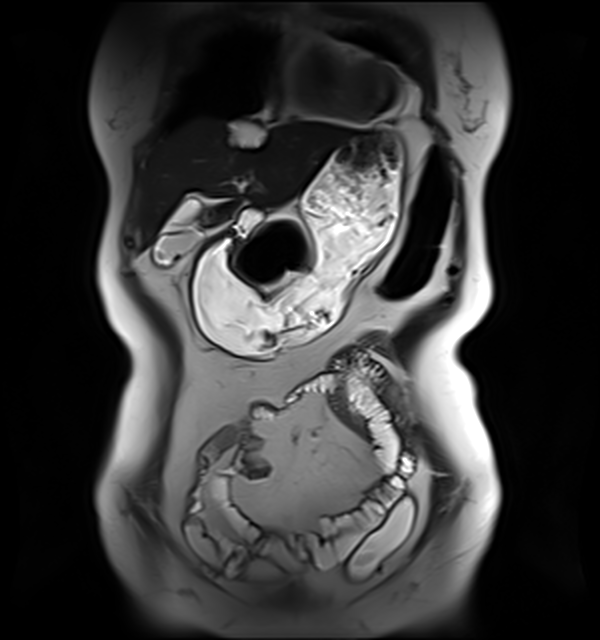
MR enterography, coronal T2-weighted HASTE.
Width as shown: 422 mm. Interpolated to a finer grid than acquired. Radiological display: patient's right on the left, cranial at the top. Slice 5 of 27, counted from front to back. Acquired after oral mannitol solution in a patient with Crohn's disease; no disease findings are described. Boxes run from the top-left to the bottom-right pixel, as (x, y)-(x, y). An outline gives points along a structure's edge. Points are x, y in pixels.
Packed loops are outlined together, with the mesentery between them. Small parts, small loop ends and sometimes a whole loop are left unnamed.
Seen on this image: the stomach on both sides, the duodenum on the right side, the small intestine on both sides, the transverse colon on both sides and the sigmoid colon on the left side.
Stomach: outline (364, 130) (399, 130) (407, 140) (403, 209) (389, 251) (357, 284) (343, 319) (317, 341) (259, 361) (226, 353) (208, 339) (190, 317) (188, 276) (194, 250) (200, 242) (229, 226) (233, 235) (241, 240) (241, 247) (233, 256) (233, 269) (256, 290) (271, 294) (290, 280) (307, 276) (314, 263) (314, 244) (298, 217) (298, 198) (328, 154) (352, 134).
The duodenum is seen at outline (244, 206) (263, 208) (265, 221) (253, 233) (238, 239) (230, 222).
Small intestine: outline (368, 330) (383, 330) (395, 340) (395, 355) (391, 359) (377, 353) (371, 355) (387, 368) (401, 390) (395, 407) (405, 416) (407, 431) (417, 448) (417, 469) (407, 480) (407, 491) (357, 542) (343, 565) (329, 571) (318, 571) (312, 565) (305, 573) (286, 573) (275, 561) (254, 557) (237, 577) (226, 577) (219, 565) (202, 561) (188, 547) (180, 527) (186, 515) (186, 494) (196, 477) (196, 450) (218, 428) (241, 420) (248, 413) (250, 402) (265, 400) (281, 406) (288, 390) (325, 370) (336, 350) (353, 344), excluding the area inside outline (306, 394) (323, 396) (333, 417) (369, 444) (371, 457) (379, 466) (381, 475) (351, 509) (322, 513) (317, 518) (315, 529) (282, 535) (279, 531) (262, 527) (234, 503) (232, 480) (234, 476) (243, 476) (250, 482) (257, 482) (272, 475) (274, 468) (262, 455) (264, 438) (254, 431) (252, 422) (273, 420), outline (228, 450) (233, 450) (229, 463) (215, 471) (210, 471) (210, 468) and outline (208, 502) (219, 510) (229, 530) (225, 545) (208, 533) (206, 522) (200, 515).
The transverse colon lies in 3 separate regions: outline (244, 198) (231, 214) (229, 221) (208, 229) (203, 236) (205, 239) (173, 267) (160, 269) (150, 261) (150, 248) (154, 240) (180, 228) (191, 228) (202, 206) (218, 202) (239, 202); outline (274, 220) (295, 220) (309, 246) (309, 253) (305, 263) (290, 269) (281, 281) (256, 283) (234, 265) (234, 258) (266, 222); outline (430, 144) (437, 144) (449, 154) (449, 169) (453, 174) (449, 217) (441, 238) (439, 257) (429, 283) (421, 291) (405, 301) (384, 301) (374, 293) (374, 284) (384, 275) (402, 243) (410, 204) (424, 171).
The sigmoid colon occupies outline (406, 492) (411, 492) (417, 498) (419, 507) (413, 529) (403, 547) (393, 557) (382, 561) (367, 579) (348, 583) (342, 577) (342, 568) (350, 554) (358, 542) (390, 513) (392, 506).